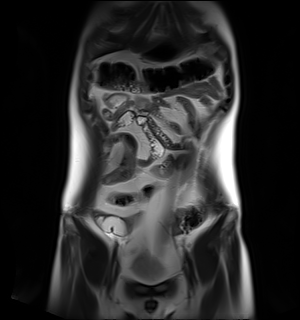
Bowel MRI (enterography), T2-weighted, coronal plane: 7 slices, ordered from front to back.
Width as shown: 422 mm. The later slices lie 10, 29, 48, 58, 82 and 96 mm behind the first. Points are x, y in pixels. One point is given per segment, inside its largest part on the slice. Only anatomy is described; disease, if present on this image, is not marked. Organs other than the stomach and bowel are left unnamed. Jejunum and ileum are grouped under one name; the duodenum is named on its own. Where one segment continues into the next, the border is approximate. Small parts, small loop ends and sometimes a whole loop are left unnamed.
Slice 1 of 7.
Stomach (166, 49), small intestine (jejunum and ileum) (161, 150), transverse colon (119, 76), sigmoid colon (186, 220).
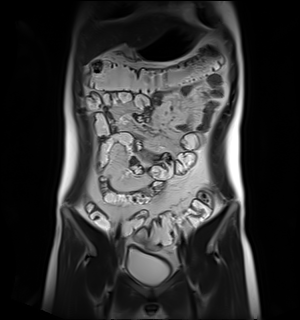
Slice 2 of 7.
Stomach (177, 41), small intestine (jejunum and ileum) (190, 156), transverse colon (103, 76), sigmoid colon (162, 231).
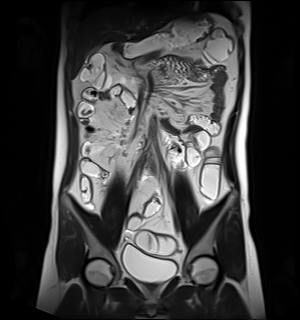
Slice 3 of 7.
Stomach (183, 32), small intestine (jejunum and ileum) (177, 160), transverse colon (219, 46), descending colon (210, 175), sigmoid colon (163, 245).
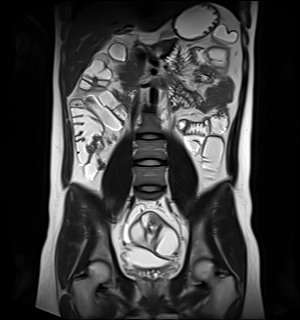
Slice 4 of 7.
Stomach (196, 22), duodenum (170, 64), small intestine (jejunum and ileum) (187, 138), cecum (83, 147), ascending colon (97, 76), transverse colon (222, 38), descending colon (213, 148), sigmoid colon (166, 241).
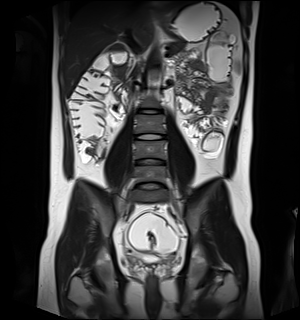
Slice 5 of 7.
Stomach (194, 23), duodenum (120, 58), small intestine (jejunum and ileum) (192, 132), appendix (94, 155), cecum (85, 148), ascending colon (87, 110), transverse colon (219, 37), descending colon (218, 59), sigmoid colon (165, 241), rectum (142, 243).
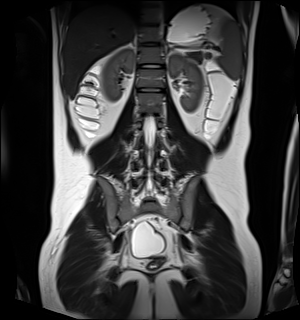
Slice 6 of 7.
Stomach (192, 23), ascending colon (85, 106), descending colon (223, 89), sigmoid colon (155, 222), rectum (145, 242).
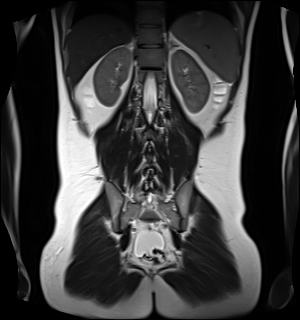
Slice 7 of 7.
Ascending colon (89, 99), descending colon (220, 88), rectum (150, 244).
In order along the tract: stomach on slices 1, 2, 3, 4, 5 and 6; duodenum on slices 4 and 5; small intestine (jejunum and ileum) on slices 1, 2, 3, 4 and 5; appendix on slice 5; cecum on slices 4 and 5; ascending colon on slices 4, 5, 6 and 7; transverse colon on slices 1, 2, 3, 4 and 5; descending colon on slices 3, 4, 5, 6 and 7; sigmoid colon on slices 1, 2, 3, 4, 5 and 6; rectum on slices 5, 6 and 7.